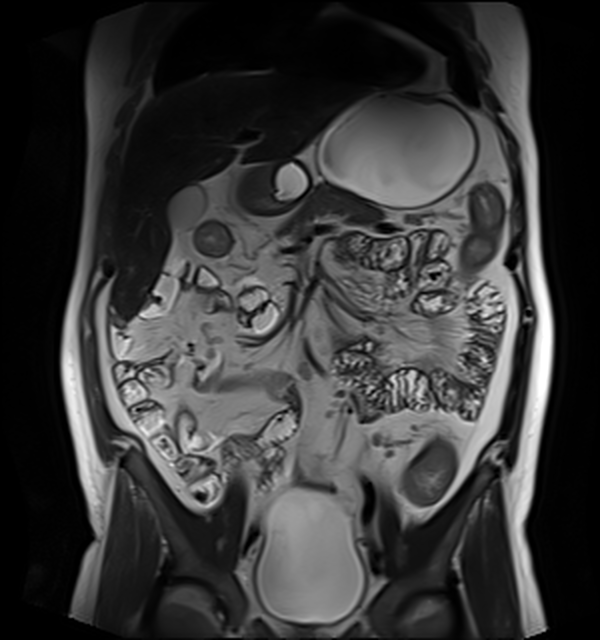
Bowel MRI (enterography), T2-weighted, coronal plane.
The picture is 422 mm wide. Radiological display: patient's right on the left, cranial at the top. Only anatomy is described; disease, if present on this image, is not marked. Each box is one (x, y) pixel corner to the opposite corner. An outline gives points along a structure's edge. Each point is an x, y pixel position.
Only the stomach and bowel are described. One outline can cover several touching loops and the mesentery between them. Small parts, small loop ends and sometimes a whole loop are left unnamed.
Gastrointestinal tract on this slice:
- Stomach: box (238, 160) to (311, 215); box (316, 94) to (479, 211)
- Duodenum: box (334, 232) to (373, 261)
- Small intestine: outline 110,322 133,338 129,357 138,364 159,358 168,350 181,356 173,368 171,387 151,392 151,397 163,406 165,421 170,426 176,412 187,408 197,420 198,432 211,432 220,438 232,434 253,436 272,414 282,409 282,402 272,399 264,389 262,378 272,372 283,372 293,378 301,398 299,427 283,442 285,459 279,468 277,481 267,491 258,489 264,468 255,459 246,459 229,474 227,483 211,505 204,505 192,497 186,482 134,425 118,397 112,379 114,358 108,349, minus the area inside outline 212,448 217,448 219,450 221,471 216,471 216,462 211,457 204,455; outline 170,258 187,260 192,270 198,266 209,268 234,300 240,291 240,278 255,274 270,292 277,292 283,298 281,329 265,343 258,343 242,331 235,311 208,313 208,296 195,287 182,291 171,311 165,315 140,319 138,310 148,301 152,284; outline 212,350 221,354 219,379 237,378 241,382 237,387 229,391 210,389 203,393 192,387 194,360 203,360; outline 416,228 445,230 453,242 445,259 455,277 462,282 491,282 505,304 507,317 495,369 475,421 466,421 455,411 411,409 384,413 373,421 366,421 362,415 362,396 354,395 352,388 332,373 334,352 346,340 369,336 377,342 373,357 386,374 400,366 413,366 424,372 441,368 462,377 458,356 470,335 464,302 460,301 449,313 435,317 412,313 410,302 416,295 415,289 395,301 376,299 374,296 386,283 386,274 377,269 366,269 358,263 368,253 374,238 391,238
- Transverse colon: box (192, 220) to (235, 259); box (466, 180) to (499, 207)
- Descending colon: outline 434,436 445,438 459,458 457,477 445,489 430,481 424,468 414,461 416,452; outline 500,192 503,194 507,213 499,249 481,271 468,273 456,261 456,254 472,233 474,225 468,204 474,208 485,208 498,199
- Sigmoid colon: outline 294,456 301,458 301,467 312,480 335,480 339,488 337,493 326,495 303,487 294,487 292,485; outline 408,460 417,462 425,472 425,479 445,492 433,505 412,507 398,493 400,472